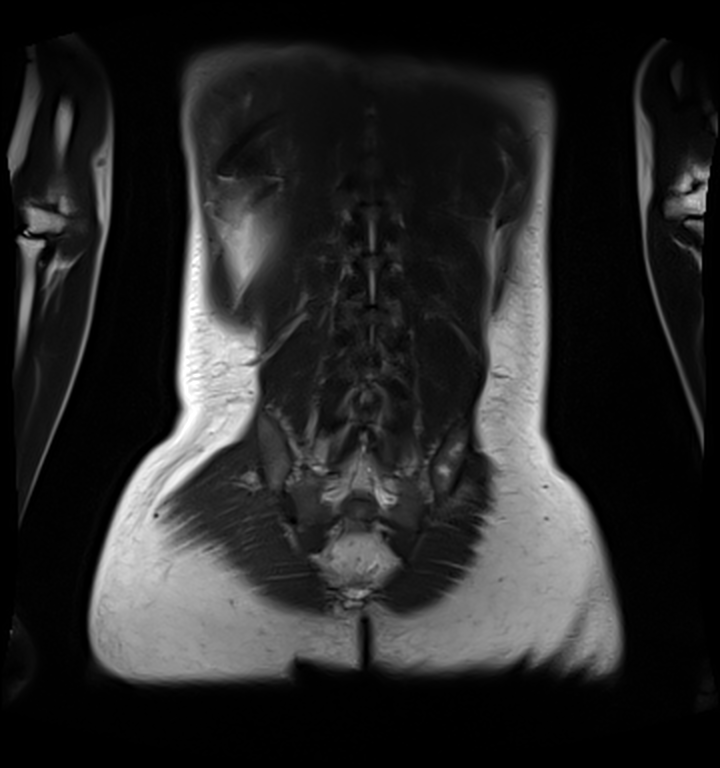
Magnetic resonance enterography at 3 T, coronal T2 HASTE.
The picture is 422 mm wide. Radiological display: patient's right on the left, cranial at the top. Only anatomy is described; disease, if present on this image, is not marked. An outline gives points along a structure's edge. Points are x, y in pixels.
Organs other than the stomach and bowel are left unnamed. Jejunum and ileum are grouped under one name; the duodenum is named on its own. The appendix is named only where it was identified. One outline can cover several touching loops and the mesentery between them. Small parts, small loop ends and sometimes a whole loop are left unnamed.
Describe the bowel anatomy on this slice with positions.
This slice shows the rectum.
Rectum: outline (344, 534) (373, 534) (385, 546) (387, 553) (371, 577) (344, 581) (326, 567) (326, 550).